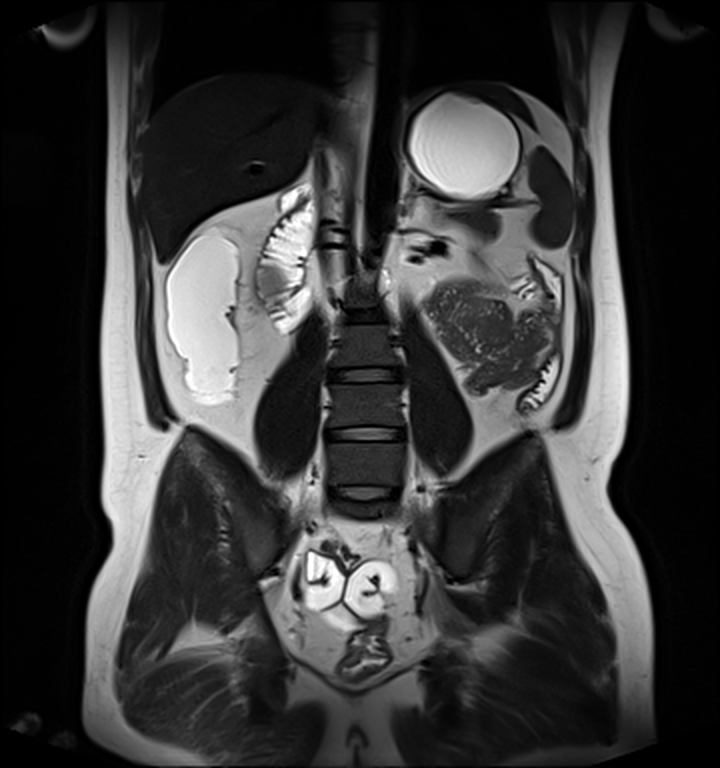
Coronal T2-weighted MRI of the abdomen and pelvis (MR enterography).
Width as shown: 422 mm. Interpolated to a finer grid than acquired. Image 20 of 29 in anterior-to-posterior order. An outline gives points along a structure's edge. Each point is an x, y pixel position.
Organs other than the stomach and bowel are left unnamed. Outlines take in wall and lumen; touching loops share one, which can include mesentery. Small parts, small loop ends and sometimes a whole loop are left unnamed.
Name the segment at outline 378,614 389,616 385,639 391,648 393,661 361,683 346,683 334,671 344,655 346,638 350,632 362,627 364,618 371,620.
Rectum.
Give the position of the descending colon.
Outline 530,252 535,252 557,270 565,282 561,320 563,365 551,397 539,409 520,415 516,411 516,398 534,385 552,337 552,328 542,313 542,290 526,259.
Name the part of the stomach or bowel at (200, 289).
Ascending colon.
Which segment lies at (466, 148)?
Stomach.
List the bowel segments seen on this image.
This slice shows the stomach on the left side, the duodenum on the right side, the jejunum/ileum on both sides, the ascending colon on the right side, the descending colon on the left side, the sigmoid colon and the rectum.